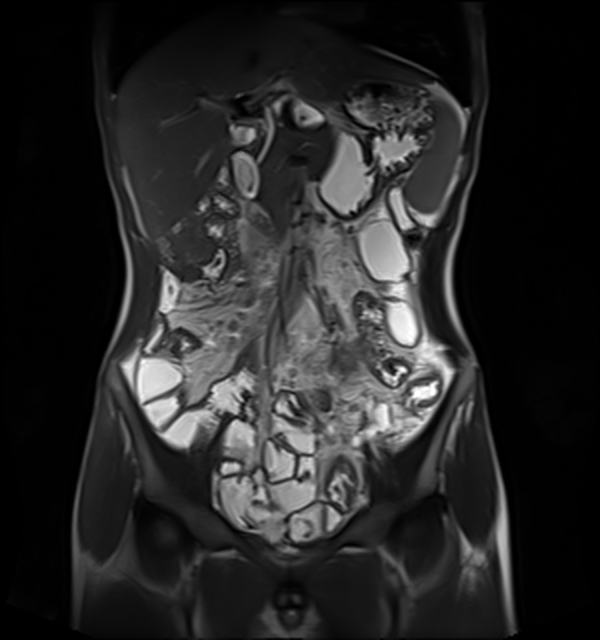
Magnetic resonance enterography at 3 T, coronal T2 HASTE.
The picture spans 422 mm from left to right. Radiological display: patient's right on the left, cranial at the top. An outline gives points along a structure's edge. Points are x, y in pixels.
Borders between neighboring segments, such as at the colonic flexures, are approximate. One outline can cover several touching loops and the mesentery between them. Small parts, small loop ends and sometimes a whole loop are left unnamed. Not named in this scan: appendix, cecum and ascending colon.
The stomach lies in 2 separate regions: outline (280, 92) (293, 92) (315, 104) (327, 121) (317, 129) (300, 129) (287, 117) (280, 117) (272, 123) (268, 119) (268, 102); outline (360, 80) (419, 84) (427, 88) (435, 102) (435, 123) (429, 143) (413, 167) (388, 181) (363, 215) (344, 221) (324, 207) (316, 193) (316, 184) (330, 161) (338, 130) (349, 130) (362, 138) (368, 133) (354, 125) (340, 107) (344, 92).
The small intestine lies in 3 separate regions: outline (236, 148) (247, 148) (257, 154) (261, 176) (259, 201) (242, 201) (241, 217) (237, 220) (237, 239) (245, 277) (239, 283) (228, 281) (223, 285) (208, 285) (205, 281) (184, 283) (179, 303) (167, 314) (167, 321) (172, 328) (181, 326) (193, 332) (203, 342) (199, 349) (181, 360) (185, 374) (183, 391) (188, 404) (203, 398) (208, 386) (232, 369) (242, 350) (251, 348) (255, 352) (259, 410) (255, 451) (258, 454) (268, 437) (274, 390) (329, 390) (333, 400) (331, 411) (320, 413) (319, 419) (325, 422) (330, 416) (335, 416) (337, 425) (335, 433) (324, 435) (319, 440) (315, 452) (319, 495) (327, 497) (306, 497) (287, 516) (285, 535) (281, 539) (274, 539) (276, 528) (273, 523) (248, 529) (226, 515) (220, 507) (216, 471) (222, 459) (220, 436) (214, 435) (203, 445) (189, 449) (170, 449) (160, 445) (148, 420) (142, 415) (134, 387) (136, 358) (152, 327) (152, 316) (158, 303) (158, 258) (168, 247) (166, 236) (170, 224) (190, 192) (205, 182); outline (260, 208) (267, 210) (275, 222) (275, 229) (269, 235) (262, 233) (248, 221) (248, 212); outline (362, 396) (371, 396) (378, 402) (389, 404) (389, 431) (376, 433) (371, 437) (368, 437) (372, 435) (371, 431) (354, 433) (358, 429) (360, 416) (352, 408) (362, 405).
The transverse colon occupies outline (386, 204) (401, 243) (413, 260) (407, 277) (413, 286) (413, 303) (423, 328) (423, 345) (417, 351) (391, 342) (391, 351) (395, 354) (393, 361) (397, 362) (399, 356) (411, 364) (411, 373) (401, 378) (401, 385) (393, 387) (382, 385) (361, 359) (345, 373) (334, 365) (334, 352) (342, 346) (349, 346) (358, 337) (352, 317) (354, 294) (365, 290) (384, 305) (382, 284) (372, 279) (360, 263) (358, 240) (360, 224) (368, 219) (364, 216) (368, 212) (368, 218) (387, 214).
The descending colon lies in 2 separate regions: outline (392, 186) (397, 186) (407, 213) (417, 216) (423, 224) (427, 239) (419, 247) (412, 247) (407, 243) (404, 247) (402, 243) (398, 226) (386, 203) (388, 190); outline (422, 368) (443, 370) (441, 381) (429, 387) (410, 387) (402, 383) (404, 376).
The sigmoid colon appears in 2 parts: outline (344, 454) (355, 462) (359, 470) (361, 490) (359, 503) (349, 512) (347, 519) (345, 513) (326, 501) (328, 496) (324, 493) (324, 482) (326, 476) (330, 475) (332, 462) (336, 458) (343, 458); outline (442, 380) (445, 384) (443, 395) (435, 407) (421, 417) (404, 409) (400, 401) (400, 392) (404, 386) (429, 388).